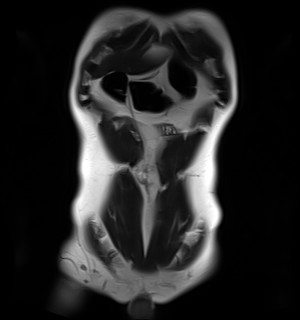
MR enterography, coronal T2-weighted HASTE: 6 images, anterior to posterior.
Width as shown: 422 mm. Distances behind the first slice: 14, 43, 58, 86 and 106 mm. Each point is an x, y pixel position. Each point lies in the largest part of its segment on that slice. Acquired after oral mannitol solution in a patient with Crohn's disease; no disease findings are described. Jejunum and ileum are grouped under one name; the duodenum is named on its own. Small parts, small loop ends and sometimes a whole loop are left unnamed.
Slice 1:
Small bowel (167, 129), transverse colon (146, 97).
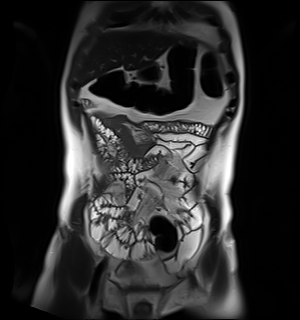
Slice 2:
Stomach (150, 73), small bowel (197, 214), transverse colon (147, 98), descending colon (211, 84), sigmoid colon (166, 237).
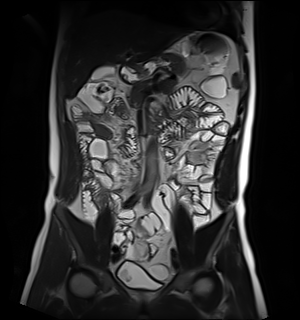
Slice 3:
Stomach (129, 73), duodenum (164, 122), small bowel (216, 118), cecum (105, 180), ascending colon (94, 95), transverse colon (197, 44), descending colon (216, 86), sigmoid colon (151, 224).
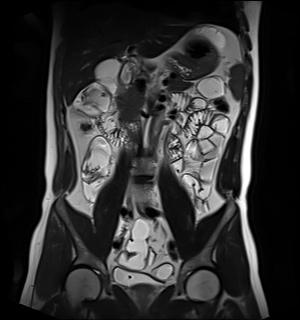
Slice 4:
Stomach (200, 58), duodenum (125, 77), small bowel (187, 179), cecum (90, 182), ascending colon (95, 98), transverse colon (216, 37), descending colon (213, 88), sigmoid colon (138, 255).
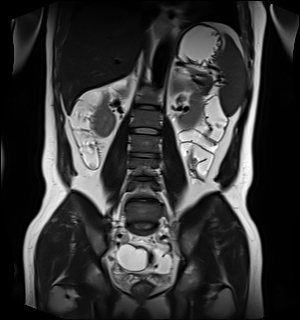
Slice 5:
Stomach (199, 45), duodenum (112, 89), small bowel (212, 149), ascending colon (79, 119), descending colon (214, 116), sigmoid colon (132, 258), rectum (142, 289).
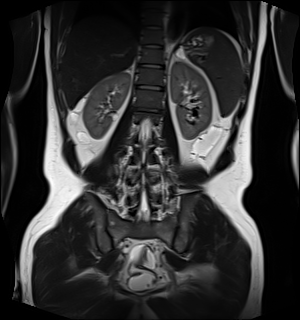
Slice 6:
Stomach (194, 45), ascending colon (75, 115), descending colon (201, 148), sigmoid colon (135, 254), rectum (142, 278).
In order along the tract: stomach (slices 2, 3, 4, 5 and 6); duodenum (slices 3, 4 and 5); small bowel (slices 1, 2, 3, 4 and 5); cecum (slices 3 and 4); ascending colon (slices 3, 4, 5 and 6); transverse colon (slices 1, 2, 3 and 4); descending colon (slices 2, 3, 4, 5 and 6); sigmoid colon (slices 2, 3, 4, 5 and 6); rectum (slices 5 and 6).